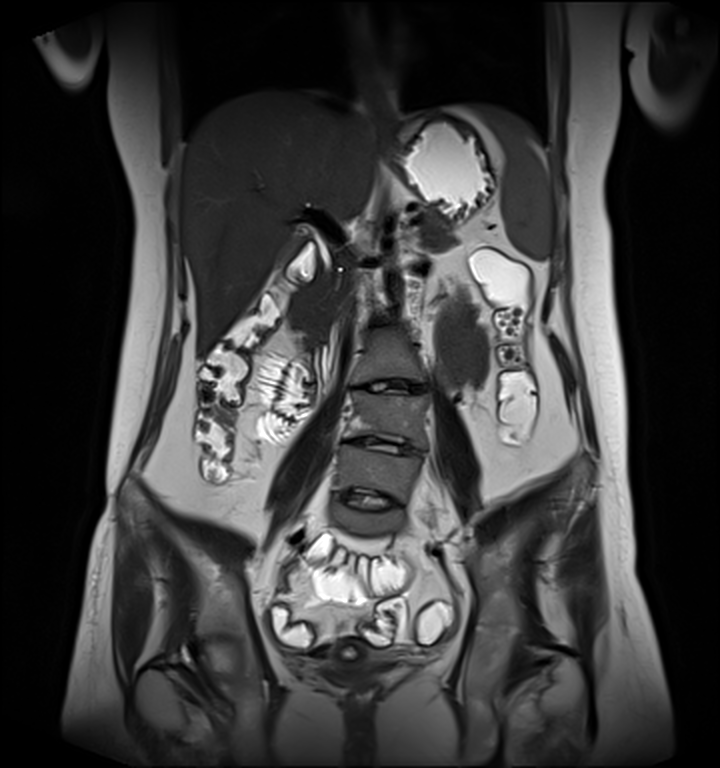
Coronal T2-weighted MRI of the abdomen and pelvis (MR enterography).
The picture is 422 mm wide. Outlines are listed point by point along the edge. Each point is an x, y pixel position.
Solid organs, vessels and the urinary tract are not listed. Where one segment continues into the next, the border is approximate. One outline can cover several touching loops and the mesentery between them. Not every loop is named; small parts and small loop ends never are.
Seen on this image: the stomach, the duodenum, the small intestine, the ascending colon on the right side, the transverse colon on the right side, the descending colon on the left side, the sigmoid colon on the left side and the rectum.
The stomach is seen at outline 442,114 461,118 477,130 495,174 493,195 461,225 446,221 418,199 390,165 392,154 426,120.
Duodenum, 2 separate parts: outline 308,238 313,238 319,246 319,263 313,281 296,291 280,274; outline 330,336 335,338 333,375 329,383 320,385 306,348.
The small intestine lies in 3 separate regions: outline 268,352 301,360 317,384 309,417 281,443 258,439 254,429 256,418 266,409 252,387 256,358; outline 274,600 287,602 294,620 307,620 315,626 317,639 311,647 292,649 274,637 266,617 266,610; outline 322,532 329,532 338,544 352,552 399,556 411,564 413,577 403,592 409,610 407,623 391,645 372,647 356,629 372,619 375,599 363,605 342,605 320,601 314,595 310,572 300,563 300,556.
Ascending colon: outline 248,312 253,314 256,326 271,333 251,358 251,377 235,420 231,477 223,485 212,485 198,471 200,448 192,439 198,407 196,370 226,330.
Transverse colon: outline 264,294 273,296 277,306 279,325 273,331 256,325 254,321 254,306.
The descending colon lies at outline 478,246 499,248 525,262 533,272 535,307 531,314 529,357 539,384 539,417 531,437 515,449 504,447 498,439 496,374 502,368 496,361 492,310 466,269 466,256.
The sigmoid colon lies at outline 434,598 443,598 459,608 459,627 439,643 420,647 410,635 412,620 418,608.
The rectum lies at outline 366,680 379,682 381,691 373,701 358,705 348,697 348,692.